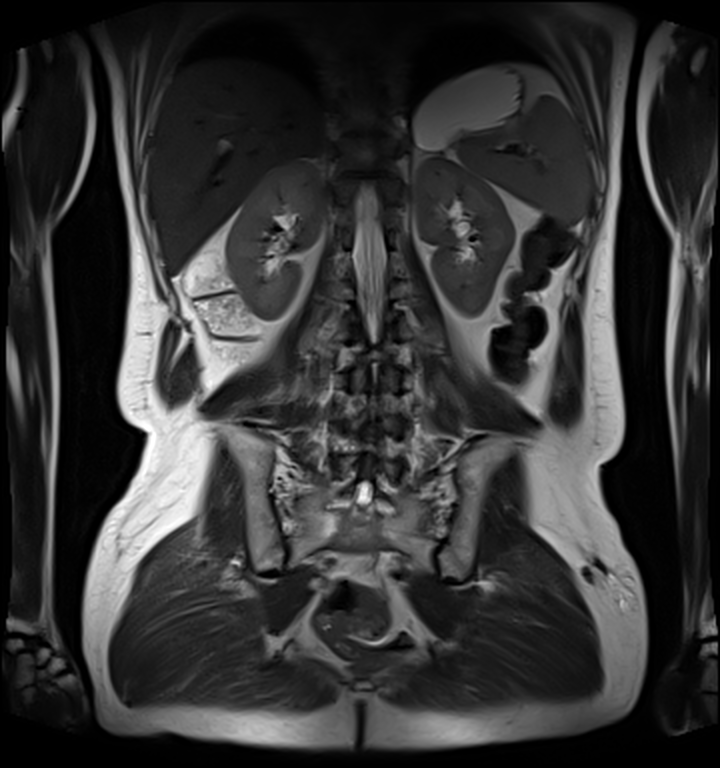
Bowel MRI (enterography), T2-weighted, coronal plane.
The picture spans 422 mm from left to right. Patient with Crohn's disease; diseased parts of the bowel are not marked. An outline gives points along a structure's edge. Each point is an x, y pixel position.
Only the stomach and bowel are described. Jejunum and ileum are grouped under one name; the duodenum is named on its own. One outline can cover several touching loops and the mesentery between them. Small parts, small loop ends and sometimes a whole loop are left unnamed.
The stomach occupies outline 484,64 509,64 521,74 523,101 519,111 501,127 466,135 443,153 416,149 410,135 410,116 422,96 440,82.
The ascending colon occupies outline 204,250 225,256 225,269 237,286 237,295 261,324 261,345 245,363 228,365 212,355 208,332 180,289 194,254.
The descending colon lies at outline 544,218 553,218 575,236 575,251 561,265 545,266 549,283 539,293 523,294 545,310 547,333 535,349 529,350 527,379 521,385 510,385 500,381 490,369 490,334 510,319 504,313 504,306 510,301 504,295 504,286 512,276 524,273 524,236.
The rectum is seen at outline 338,578 383,590 389,598 393,616 389,631 381,639 366,641 355,635 351,637 366,646 379,648 407,632 417,646 415,655 371,677 346,675 344,668 350,662 330,651 310,627 314,608.